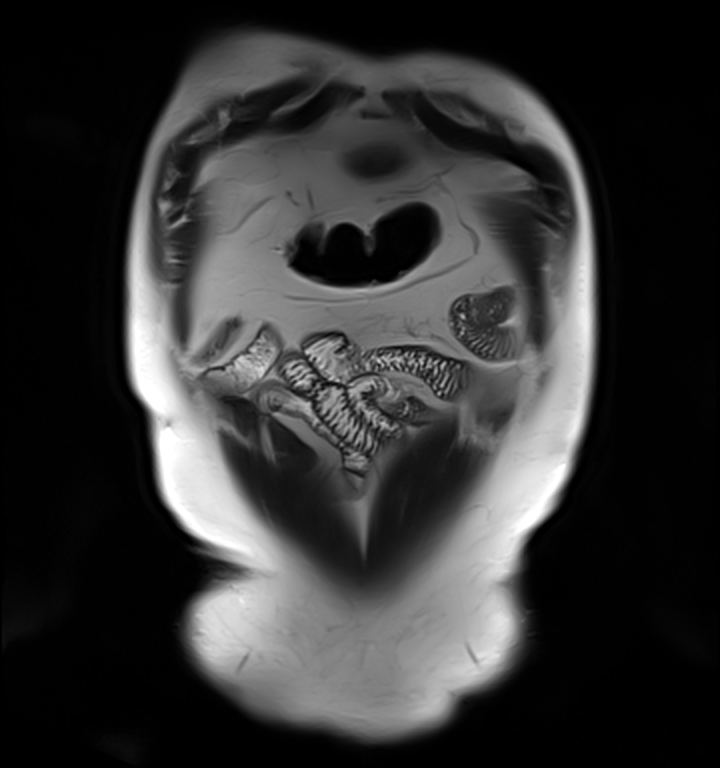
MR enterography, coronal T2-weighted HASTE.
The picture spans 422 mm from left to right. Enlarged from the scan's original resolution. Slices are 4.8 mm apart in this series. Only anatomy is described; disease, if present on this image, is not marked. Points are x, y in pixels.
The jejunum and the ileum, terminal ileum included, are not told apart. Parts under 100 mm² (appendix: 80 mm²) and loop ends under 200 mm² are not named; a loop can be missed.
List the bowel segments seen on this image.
The slice passes through the stomach, the small intestine on both sides of the midline and the transverse colon on both sides of the midline.
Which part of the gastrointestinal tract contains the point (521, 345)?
Small intestine.
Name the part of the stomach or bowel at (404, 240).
Transverse colon.
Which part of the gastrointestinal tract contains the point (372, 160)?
Stomach.